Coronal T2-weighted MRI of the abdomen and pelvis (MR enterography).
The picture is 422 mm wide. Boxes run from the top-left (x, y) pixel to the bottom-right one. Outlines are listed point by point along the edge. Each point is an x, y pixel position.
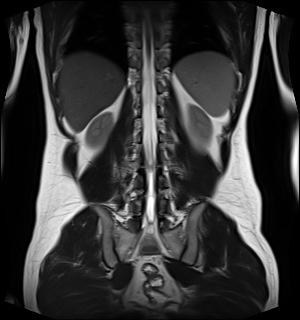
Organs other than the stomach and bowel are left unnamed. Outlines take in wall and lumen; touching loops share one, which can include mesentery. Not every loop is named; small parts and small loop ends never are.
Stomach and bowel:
- Sigmoid colon: outline 144,263 151,263 152,264 155,265 157,267 157,268 156,267 154,267 153,268 148,268 147,269 142,268 141,270 141,268
- Rectum: box (142, 268) to (167, 305)